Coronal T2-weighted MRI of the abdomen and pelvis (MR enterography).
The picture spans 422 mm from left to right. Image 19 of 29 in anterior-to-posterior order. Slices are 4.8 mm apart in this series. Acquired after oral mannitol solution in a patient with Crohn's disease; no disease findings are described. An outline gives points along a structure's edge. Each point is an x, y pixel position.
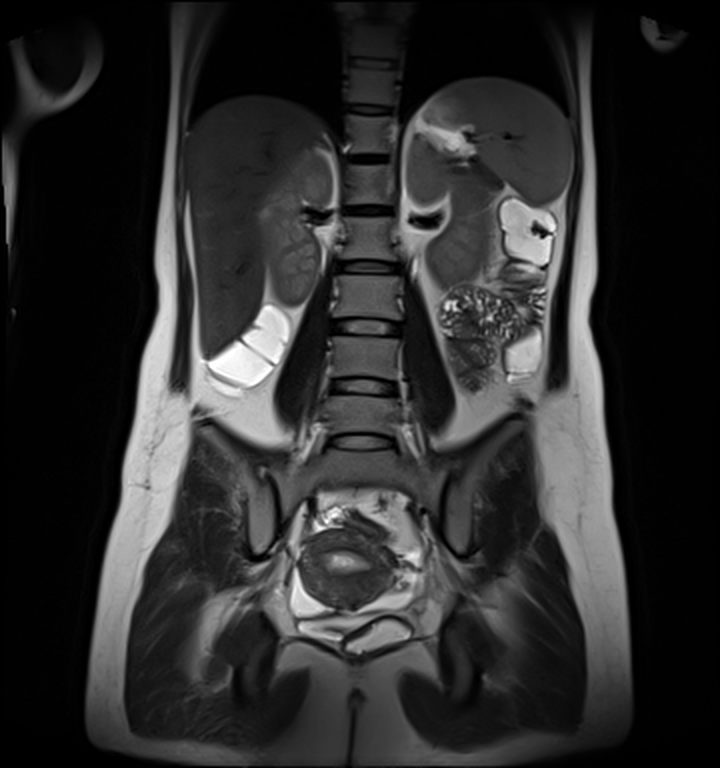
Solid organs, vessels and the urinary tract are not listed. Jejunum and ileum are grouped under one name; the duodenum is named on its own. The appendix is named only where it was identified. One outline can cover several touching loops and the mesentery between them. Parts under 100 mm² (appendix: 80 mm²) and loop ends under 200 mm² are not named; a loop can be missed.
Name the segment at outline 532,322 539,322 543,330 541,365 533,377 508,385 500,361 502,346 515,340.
Descending colon.
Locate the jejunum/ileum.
Outline 540,276 545,276 547,284 543,319 528,323 515,339 499,348 491,377 479,391 462,389 436,319 442,296 458,286 513,288.
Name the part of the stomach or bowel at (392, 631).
Rectum.
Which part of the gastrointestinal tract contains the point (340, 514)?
Sigmoid colon.
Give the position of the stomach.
Outline 430,102 447,108 448,126 455,124 465,128 463,141 473,146 471,153 444,151 416,131 418,126 414,116.
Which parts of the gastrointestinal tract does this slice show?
Seen on this image: the stomach to the left of the midline, the jejunum/ileum to the left of the midline, the ascending colon to the right of the midline, the descending colon to the left of the midline, the sigmoid colon and the rectum.